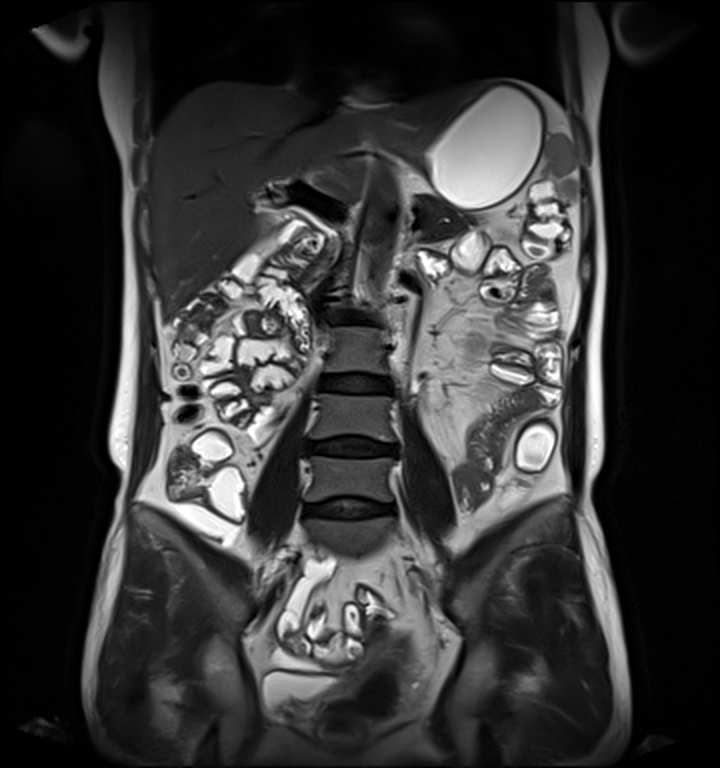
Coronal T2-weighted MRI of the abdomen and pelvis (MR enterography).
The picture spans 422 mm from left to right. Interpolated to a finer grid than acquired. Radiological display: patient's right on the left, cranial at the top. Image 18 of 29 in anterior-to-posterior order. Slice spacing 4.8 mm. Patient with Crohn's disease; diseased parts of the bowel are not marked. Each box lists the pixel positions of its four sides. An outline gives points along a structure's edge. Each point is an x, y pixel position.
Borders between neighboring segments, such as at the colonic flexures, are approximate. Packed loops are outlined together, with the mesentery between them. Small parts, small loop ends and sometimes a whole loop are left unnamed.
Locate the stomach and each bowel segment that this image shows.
The stomach occupies box left=420, top=82, right=547, bottom=211.
The duodenum appears in 2 parts: outline (292, 214) (305, 216) (327, 234) (323, 253) (297, 280) (311, 322) (311, 353) (307, 357) (294, 349) (290, 330) (273, 313) (258, 309) (254, 299) (254, 282) (262, 264) (278, 247) (276, 230); box left=414, top=248, right=449, bottom=283.
The small intestine appears in 4 parts: outline (228, 462) (233, 462) (245, 478) (245, 517) (239, 524) (237, 539) (231, 545) (220, 545) (184, 523) (176, 502) (201, 502) (204, 476); outline (246, 310) (257, 310) (263, 316) (263, 331) (283, 338) (291, 355) (303, 362) (297, 379) (273, 394) (281, 417) (263, 447) (254, 447) (241, 429) (218, 419) (198, 373) (198, 362) (210, 340) (230, 329) (234, 314); box left=270, top=558, right=365, bottom=675; outline (468, 230) (483, 230) (494, 244) (505, 244) (522, 264) (545, 264) (549, 268) (561, 314) (563, 344) (561, 405) (551, 411) (532, 413) (517, 424) (505, 444) (493, 491) (475, 509) (460, 505) (454, 470) (466, 459) (468, 426) (510, 389) (490, 373) (488, 348) (498, 338) (528, 350) (532, 342) (517, 333) (500, 333) (494, 323) (498, 310) (478, 297) (479, 277) (455, 269) (444, 275) (450, 262) (432, 250) (445, 254).
Ascending colon, 2 separate parts: outline (210, 426) (225, 430) (231, 438) (235, 448) (231, 461) (203, 476) (203, 489) (197, 501) (168, 499) (166, 466) (170, 463) (168, 458) (172, 450) (176, 446) (187, 446) (194, 434); outline (248, 250) (255, 252) (259, 262) (255, 281) (244, 287) (239, 295) (225, 296) (229, 302) (225, 313) (213, 322) (205, 339) (195, 342) (197, 353) (187, 360) (193, 368) (193, 377) (187, 383) (199, 388) (201, 397) (195, 403) (205, 406) (207, 415) (197, 427) (180, 425) (174, 414) (178, 406) (186, 402) (176, 397) (176, 390) (182, 382) (170, 373) (172, 364) (182, 361) (170, 353) (174, 339) (172, 324) (184, 315) (196, 298) (211, 292) (216, 280) (227, 276).
Descending colon, 2 separate parts: outline (534, 416) (547, 416) (555, 424) (557, 445) (553, 457) (521, 499) (504, 503) (506, 488) (522, 477) (512, 457) (516, 434) (522, 424); box left=520, top=196, right=573, bottom=261.
Sigmoid colon: outline (358, 582) (379, 592) (395, 612) (387, 635) (381, 639) (370, 639) (366, 633) (364, 612) (354, 599) (354, 586).
The rectum lies at outline (390, 666) (399, 672) (399, 687) (395, 694) (399, 700) (397, 717) (378, 719) (368, 717) (362, 711) (359, 717) (367, 728) (367, 739) (359, 745) (324, 743) (314, 735) (314, 726) (326, 704) (349, 704) (354, 692) (361, 690) (380, 670).